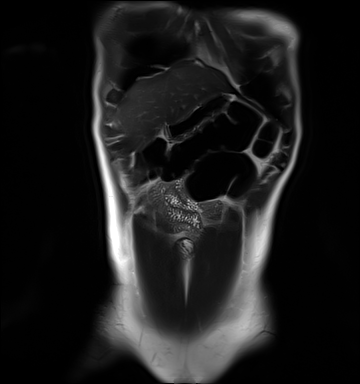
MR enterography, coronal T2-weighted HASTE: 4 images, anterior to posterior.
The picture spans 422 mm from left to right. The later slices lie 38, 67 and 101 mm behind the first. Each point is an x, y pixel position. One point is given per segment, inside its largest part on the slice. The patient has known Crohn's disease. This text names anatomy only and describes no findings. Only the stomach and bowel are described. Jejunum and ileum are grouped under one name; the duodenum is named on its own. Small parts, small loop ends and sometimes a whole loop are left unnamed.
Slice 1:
Stomach (176, 131), small intestine (jejunum and ileum) (187, 243), transverse colon (234, 131), descending colon (264, 143), sigmoid colon (234, 174).
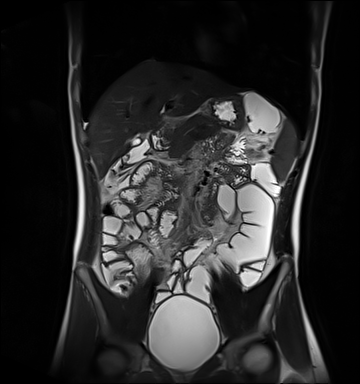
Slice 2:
Stomach (229, 111), small intestine (jejunum and ileum) (115, 288), cecum (114, 265), ascending colon (111, 225), transverse colon (117, 177), descending colon (263, 118), sigmoid colon (252, 243).
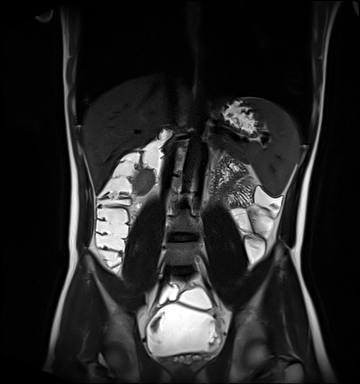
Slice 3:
Stomach (237, 113), duodenum (152, 155), small intestine (jejunum and ileum) (235, 168), cecum (115, 264), ascending colon (112, 228), descending colon (256, 248), sigmoid colon (256, 221).
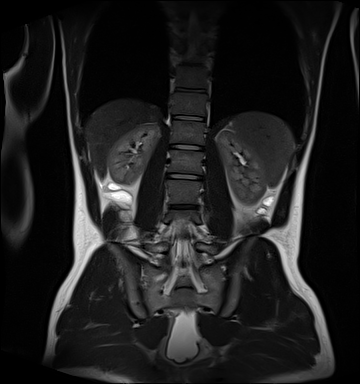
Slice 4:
Ascending colon (122, 198), descending colon (267, 202), rectum (183, 345).
In order along the tract: stomach (slices 1, 2 and 3); duodenum (slice 3); small intestine (jejunum and ileum) (slices 1, 2 and 3); cecum (slices 2 and 3); ascending colon (slices 2, 3 and 4); transverse colon (slices 1 and 2); descending colon (slices 1, 2, 3 and 4); sigmoid colon (slices 1, 2 and 3); rectum (slice 4).